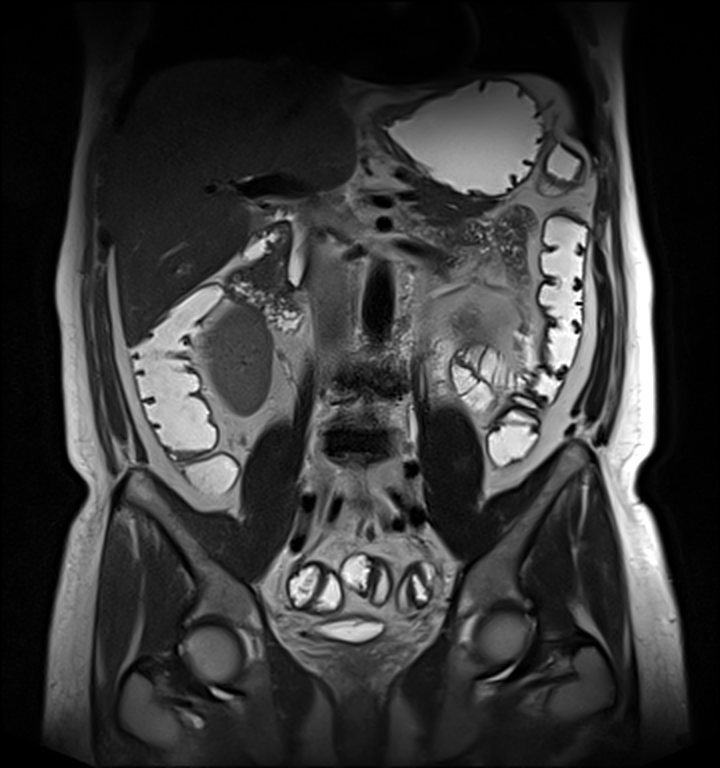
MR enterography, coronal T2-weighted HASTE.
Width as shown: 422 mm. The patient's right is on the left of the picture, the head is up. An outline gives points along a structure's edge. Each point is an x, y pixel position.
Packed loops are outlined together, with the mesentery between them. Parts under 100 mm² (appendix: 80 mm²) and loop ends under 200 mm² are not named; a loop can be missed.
Seen on this image: the stomach, the duodenum on the patient's right, the small intestine (jejunum and ileum) on the patient's left, the cecum on the patient's right, the ascending colon on the patient's right, the transverse colon on both sides of the midline, the descending colon on the patient's left and the sigmoid colon on both sides of the midline.
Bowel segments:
- Stomach: outline (490, 76) (513, 78) (531, 90) (543, 106) (545, 143) (541, 157) (519, 189) (499, 201) (462, 197) (386, 155) (372, 125) (380, 108) (415, 102) (426, 94)
- Duodenum: outline (242, 266) (249, 270) (256, 282) (276, 294) (297, 300) (305, 308) (305, 321) (293, 333) (272, 329) (259, 311) (234, 301) (226, 293) (228, 272); outline (274, 220) (289, 220) (293, 228) (291, 239) (255, 265) (242, 263) (242, 240)
- Small intestine (jejunum and ileum): outline (516, 202) (539, 214) (537, 225) (527, 234) (527, 329) (535, 348) (535, 365) (521, 391) (506, 393) (496, 389) (497, 405) (487, 415) (476, 417) (456, 401) (451, 391) (445, 397) (434, 393) (428, 381) (428, 352) (436, 340) (451, 340) (455, 346) (462, 338) (469, 338) (487, 344) (499, 354) (504, 366) (515, 368) (520, 353) (512, 339) (518, 315) (518, 290) (504, 269) (497, 245) (485, 253) (478, 253) (480, 246) (471, 243) (451, 251) (434, 251) (416, 243) (402, 226) (417, 224) (422, 218) (422, 222) (440, 226) (495, 218) (506, 206)
- Cecum: outline (216, 452) (233, 456) (239, 464) (239, 479) (231, 493) (206, 493) (188, 481) (176, 465) (176, 460) (205, 460)
- Ascending colon: outline (166, 308) (184, 318) (205, 322) (191, 353) (205, 397) (221, 428) (217, 451) (205, 459) (176, 459) (174, 463) (158, 447) (132, 383) (128, 346) (132, 340) (145, 338)
- Transverse colon: outline (204, 282) (221, 282) (225, 294) (223, 303) (218, 303) (207, 316) (209, 319) (196, 321) (172, 309) (178, 300) (183, 300); outline (560, 136) (576, 152) (583, 154) (587, 170) (585, 179) (579, 187) (570, 189) (561, 197) (540, 199) (534, 190) (544, 173) (542, 162)
- Descending colon: outline (560, 208) (583, 216) (589, 224) (579, 353) (565, 374) (561, 393) (541, 418) (541, 429) (529, 423) (492, 427) (490, 422) (496, 412) (510, 405) (508, 396) (521, 392) (532, 377) (532, 370) (540, 365) (544, 331) (536, 307) (540, 232) (544, 220)
- Sigmoid colon: outline (352, 552) (385, 556) (393, 564) (396, 582) (406, 564) (414, 560) (433, 562) (439, 579) (431, 605) (398, 615) (395, 597) (385, 607) (376, 607) (344, 585) (341, 609) (335, 615) (320, 617) (294, 609) (284, 599) (284, 580) (302, 562) (321, 558) (337, 570); outline (518, 424) (529, 424) (539, 430) (541, 437) (537, 447) (525, 461) (509, 469) (492, 469) (486, 455) (488, 430) (494, 426)